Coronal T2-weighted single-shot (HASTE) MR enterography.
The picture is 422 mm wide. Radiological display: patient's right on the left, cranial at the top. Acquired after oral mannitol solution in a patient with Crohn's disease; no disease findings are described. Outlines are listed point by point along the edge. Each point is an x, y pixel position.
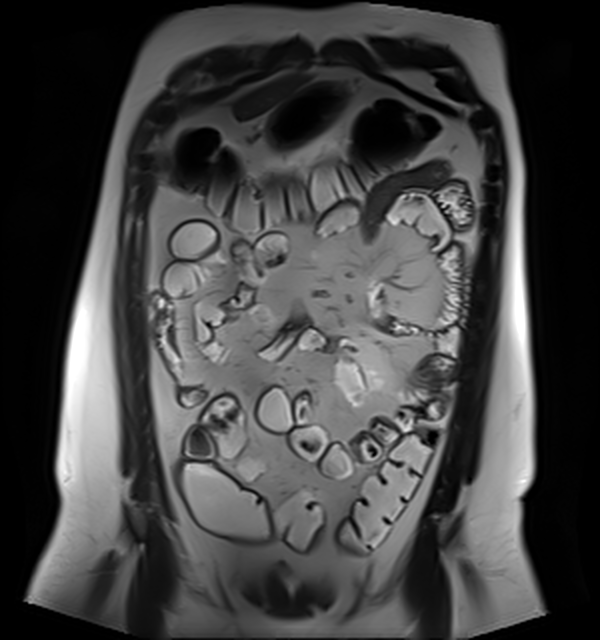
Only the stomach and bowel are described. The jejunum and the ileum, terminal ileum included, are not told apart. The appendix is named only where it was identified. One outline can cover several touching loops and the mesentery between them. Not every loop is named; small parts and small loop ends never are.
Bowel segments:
- Stomach: outline 322,78 347,82 353,92 349,105 337,121 311,143 289,153 274,151 268,145 264,131 268,116 296,90
- Small intestine (jejunum and ileum): outline 192,218 211,222 219,230 224,248 236,238 255,240 268,230 279,230 289,238 289,253 281,265 267,270 257,286 255,305 247,311 240,311 237,319 226,321 215,330 215,339 227,350 227,359 223,363 212,363 198,351 192,329 192,306 198,300 217,304 229,298 236,289 234,266 228,265 193,295 173,302 175,343 183,358 183,379 188,384 203,384 207,388 207,399 201,405 184,409 174,399 174,382 152,339 154,310 148,298 160,287 160,274 172,259 168,251 170,232 180,222; outline 436,158 447,160 451,164 451,175 469,184 475,202 475,221 471,229 455,236 465,244 471,297 459,359 449,388 451,399 447,411 439,421 422,421 417,429 402,435 383,452 381,459 360,463 351,477 341,481 324,477 313,463 292,453 285,435 270,433 256,423 254,408 258,398 270,386 281,386 290,396 307,390 313,400 309,419 323,426 329,437 338,442 347,442 360,430 365,430 374,416 391,416 402,403 402,392 408,385 410,372 426,354 434,351 434,344 425,335 394,337 378,331 368,319 366,292 372,284 381,282 385,309 392,316 433,330 444,299 446,280 428,249 428,240 411,227 382,223 377,237 366,243 357,225 322,239 314,233 314,224 318,216 344,200 363,202 368,192 390,174; outline 296,312 307,314 313,325 326,336 347,338 351,347 329,353 300,351 294,347 279,361 260,359 256,352; outline 342,354 351,356 359,364 367,380 367,391 359,407 352,407 334,385 334,362
- Transverse colon: outline 378,98 397,98 420,112 427,112 443,124 443,129 417,157 401,169 384,175 367,193 348,197 323,213 304,213 259,233 236,233 204,207 199,195 176,191 164,179 162,164 172,153 176,136 186,128 213,126 221,132 223,143 239,154 245,175 258,186 272,172 291,172 305,182 314,164 322,160 346,159 356,114
- Descending colon: outline 424,426 439,428 441,439 415,495 393,522 391,531 382,535 374,508 360,501 362,484 378,471 390,448 402,436
- Sigmoid colon: outline 224,392 233,392 249,410 249,443 239,459 226,461 223,467 244,488 265,498 274,510 290,494 307,490 325,510 325,527 309,553 292,551 279,535 263,545 234,543 208,535 196,525 186,506 178,499 170,466 176,461 178,448 194,418 212,398; outline 358,498 362,504 373,508 381,535 387,536 365,557 344,553 334,541 336,526 350,513 350,506